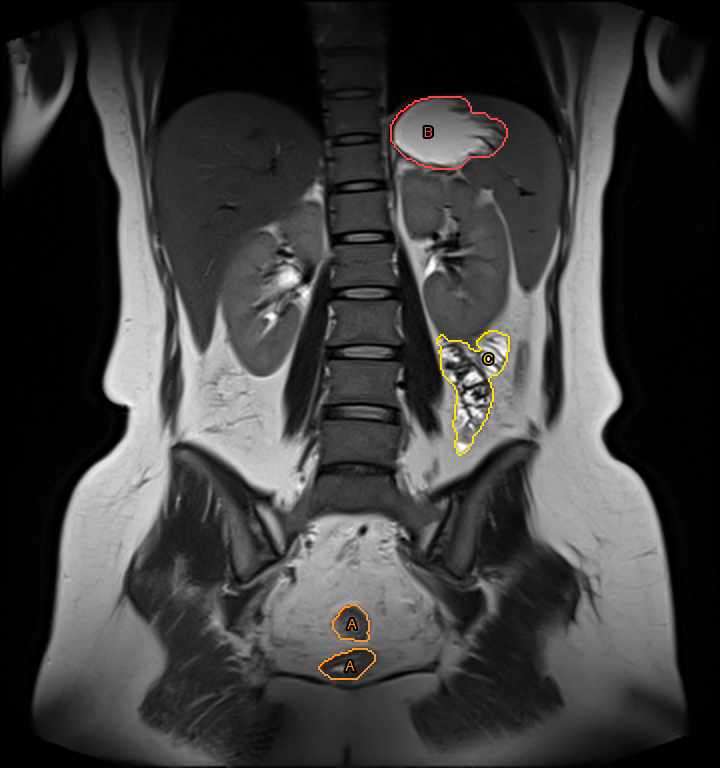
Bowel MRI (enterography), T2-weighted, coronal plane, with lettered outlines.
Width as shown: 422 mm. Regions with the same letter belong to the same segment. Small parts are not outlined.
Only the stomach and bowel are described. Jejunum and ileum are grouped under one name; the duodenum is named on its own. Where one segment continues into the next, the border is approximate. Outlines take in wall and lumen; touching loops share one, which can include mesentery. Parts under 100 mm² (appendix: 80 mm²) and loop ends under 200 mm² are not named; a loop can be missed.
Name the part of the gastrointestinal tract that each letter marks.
A: rectum
B: stomach
C: small intestine